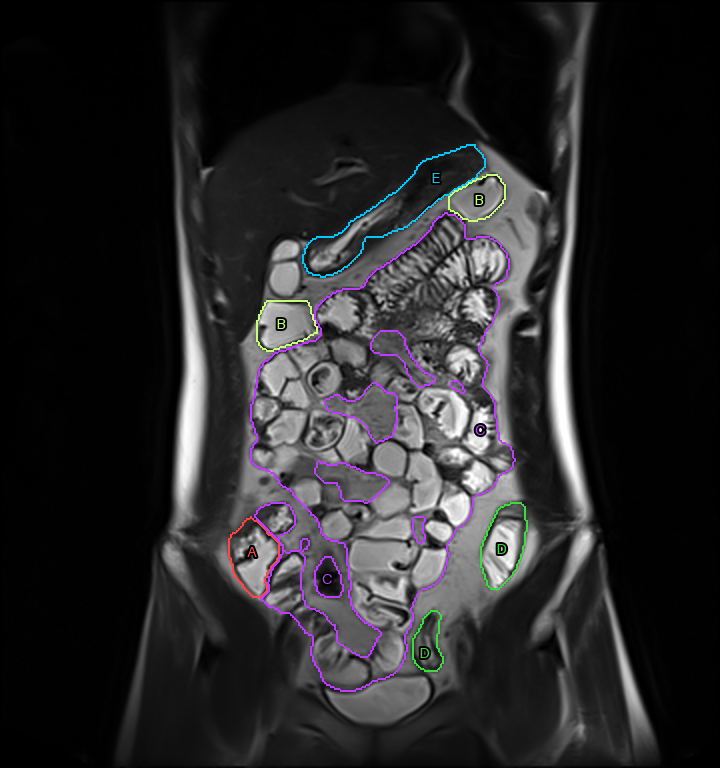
Magnetic resonance enterography at 3 T, coronal T2 HASTE, with regions outlined and lettered.
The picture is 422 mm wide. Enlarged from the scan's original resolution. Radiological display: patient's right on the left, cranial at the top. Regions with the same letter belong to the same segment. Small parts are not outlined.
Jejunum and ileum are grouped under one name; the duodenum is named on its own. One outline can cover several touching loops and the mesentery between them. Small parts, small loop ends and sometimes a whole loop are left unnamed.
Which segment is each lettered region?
A: cecum
B: transverse colon
C: small intestine (jejunum and ileum)
D: sigmoid colon
E: stomach